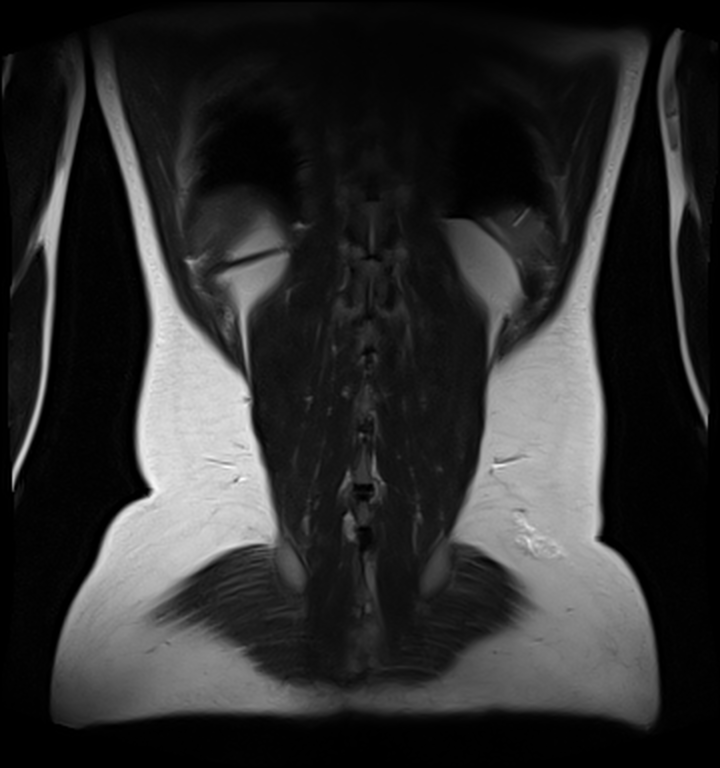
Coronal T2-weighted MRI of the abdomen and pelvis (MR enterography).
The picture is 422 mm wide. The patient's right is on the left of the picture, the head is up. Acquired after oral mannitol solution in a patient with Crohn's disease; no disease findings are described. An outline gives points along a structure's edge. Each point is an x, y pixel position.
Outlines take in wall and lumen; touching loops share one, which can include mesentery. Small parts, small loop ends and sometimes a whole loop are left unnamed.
No stomach, small bowel, colon or rectum is identified on this slice.